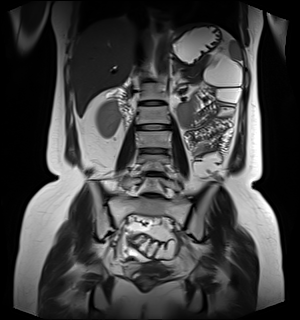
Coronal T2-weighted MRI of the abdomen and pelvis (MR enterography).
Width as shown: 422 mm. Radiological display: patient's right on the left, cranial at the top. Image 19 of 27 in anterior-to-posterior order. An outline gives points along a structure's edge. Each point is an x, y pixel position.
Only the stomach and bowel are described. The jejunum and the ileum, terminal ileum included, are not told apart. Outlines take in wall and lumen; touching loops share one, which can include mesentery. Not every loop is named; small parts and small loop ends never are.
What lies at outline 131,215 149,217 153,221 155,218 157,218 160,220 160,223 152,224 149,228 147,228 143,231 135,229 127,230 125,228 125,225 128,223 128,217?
Small intestine.
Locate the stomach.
Outline 202,25 216,26 221,32 221,40 213,50 205,53 192,64 186,64 180,61 172,53 171,44 185,31.
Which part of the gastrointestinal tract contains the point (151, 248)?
Sigmoid colon.
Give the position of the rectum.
Outline 136,271 141,272 143,278 150,279 154,281 151,282 151,284 148,288 144,290 142,285 135,279 134,280 133,279 132,273.
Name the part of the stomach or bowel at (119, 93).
Duodenum.
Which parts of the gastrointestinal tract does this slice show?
The slice passes through the stomach on the patient's left, the duodenum, the small intestine, the descending colon on the patient's left, the sigmoid colon and the rectum.